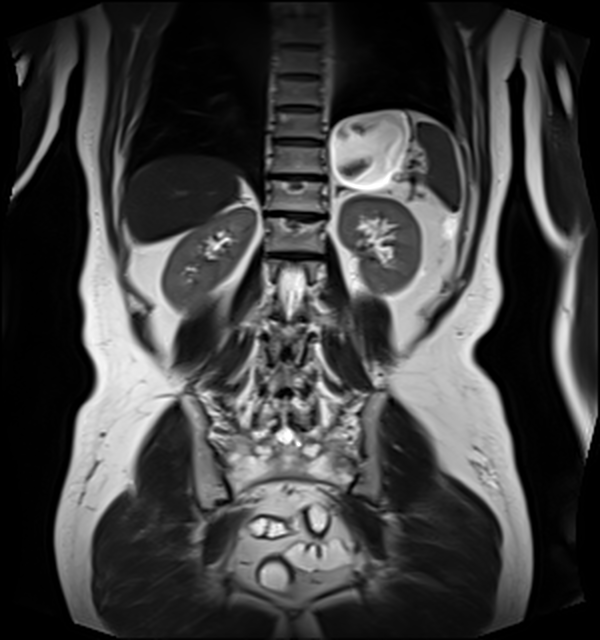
Coronal T2-weighted single-shot (HASTE) MR enterography.
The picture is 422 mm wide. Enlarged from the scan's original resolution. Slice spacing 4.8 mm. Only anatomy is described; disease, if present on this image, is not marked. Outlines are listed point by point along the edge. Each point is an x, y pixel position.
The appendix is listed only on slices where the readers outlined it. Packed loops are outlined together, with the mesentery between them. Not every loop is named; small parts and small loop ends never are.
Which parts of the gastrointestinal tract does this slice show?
This slice shows the stomach to the left of the midline, the sigmoid colon and the rectum.
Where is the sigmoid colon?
Outline 314,502 323,504 331,516 331,529 323,539 310,539 299,527 295,533 279,539 256,539 248,531 248,522 258,514 295,518 300,508; outline 336,540 345,544 351,558 349,563 341,567 323,571 302,571 284,559 284,552 294,542 323,544.
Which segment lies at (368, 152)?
Stomach.